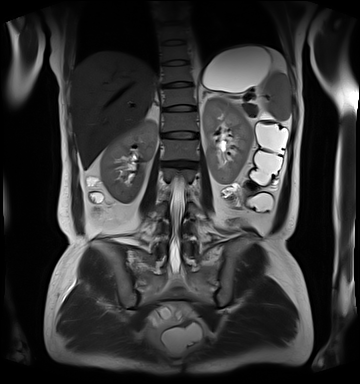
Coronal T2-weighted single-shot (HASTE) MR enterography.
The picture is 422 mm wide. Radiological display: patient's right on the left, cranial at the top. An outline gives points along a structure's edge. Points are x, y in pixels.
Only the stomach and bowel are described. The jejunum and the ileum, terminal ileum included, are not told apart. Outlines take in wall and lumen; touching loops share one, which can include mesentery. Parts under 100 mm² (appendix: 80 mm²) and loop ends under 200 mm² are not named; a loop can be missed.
This slice shows the stomach on the left side, the small bowel on both sides, the ascending colon on the right side, the descending colon on the left side and the rectum.
The stomach lies at outline 249,43 264,46 272,58 270,70 259,85 242,93 212,91 202,85 200,79 201,72 216,54 227,48.
The small bowel appears in 2 parts: outline 162,306 169,307 174,313 179,312 181,317 178,319 173,316 161,325 154,326 151,322 151,317 155,311; outline 234,182 239,184 238,195 241,203 239,209 232,208 221,197 222,188.
The ascending colon is seen at outline 93,190 103,193 104,200 101,203 95,204 89,200 88,193.
The descending colon occupies outline 264,111 268,112 279,123 286,127 289,135 283,163 278,175 267,186 261,189 273,195 274,206 267,213 259,213 244,206 242,184 247,179 248,171 253,166 252,157 257,148 254,125.
The rectum lies at outline 191,319 196,320 201,325 203,330 202,338 190,346 181,357 170,357 160,340 161,333 167,328 179,325.